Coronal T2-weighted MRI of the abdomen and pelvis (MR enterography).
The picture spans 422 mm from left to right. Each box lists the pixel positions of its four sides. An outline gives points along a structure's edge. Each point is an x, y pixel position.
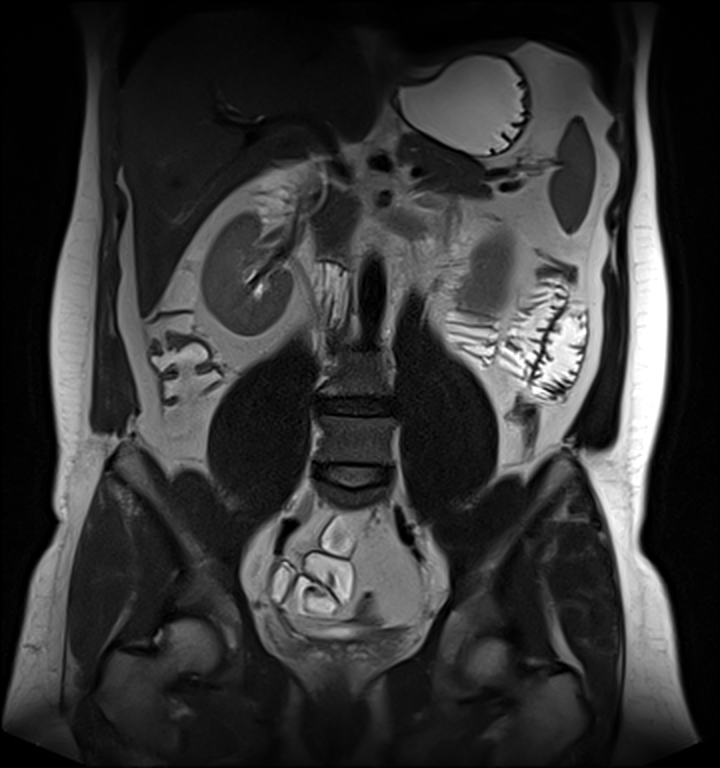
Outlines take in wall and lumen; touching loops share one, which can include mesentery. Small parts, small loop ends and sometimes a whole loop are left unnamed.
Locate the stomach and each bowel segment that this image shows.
The slice passes through the stomach on the patient's left, the duodenum, the small intestine on both sides of the midline, the ascending colon on the patient's right, the descending colon on the patient's left, the sigmoid colon and the rectum.
The stomach lies at box left=392, top=52, right=531, bottom=157.
The duodenum appears in 2 parts: box left=254, top=166, right=299, bottom=215; box left=310, top=258, right=349, bottom=325.
Small intestine, 2 separate parts: box left=268, top=516, right=355, bottom=619; outline (536, 286) (559, 288) (565, 299) (581, 306) (589, 318) (585, 359) (575, 385) (563, 401) (536, 399) (507, 371) (480, 367) (448, 341) (446, 320) (450, 314) (472, 324) (499, 324) (503, 330).
The ascending colon lies at outline (190, 248) (203, 252) (195, 333) (209, 344) (221, 381) (168, 411) (160, 405) (158, 378) (146, 361) (144, 324) (158, 311) (180, 260).
The descending colon lies at outline (518, 394) (541, 406) (539, 431) (535, 445) (529, 449) (524, 447) (522, 428) (506, 419).
The sigmoid colon lies at box left=350, top=590, right=379, bottom=625.
The rectum is seen at box left=316, top=674, right=349, bottom=707.